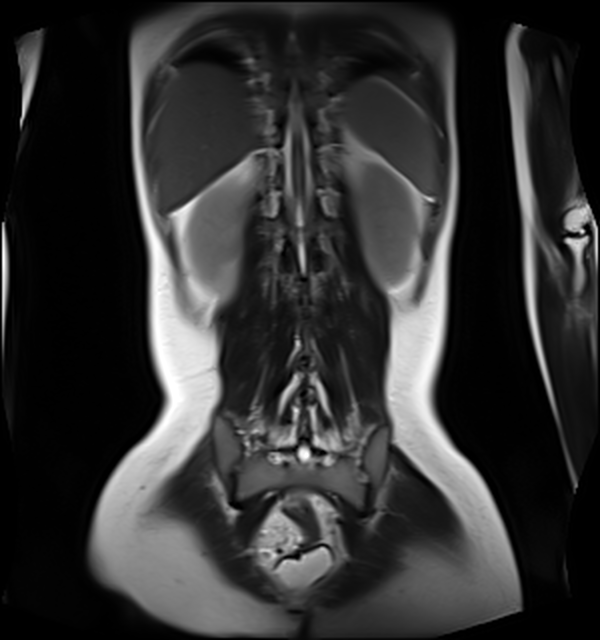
Coronal T2-weighted single-shot (HASTE) MR enterography.
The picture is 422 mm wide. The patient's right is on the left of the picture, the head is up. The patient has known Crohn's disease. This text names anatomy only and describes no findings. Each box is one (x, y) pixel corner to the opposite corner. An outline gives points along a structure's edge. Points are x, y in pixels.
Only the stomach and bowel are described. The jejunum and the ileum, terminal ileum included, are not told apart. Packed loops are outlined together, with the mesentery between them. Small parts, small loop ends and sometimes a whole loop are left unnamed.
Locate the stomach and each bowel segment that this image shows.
The rectum occupies outline 298,496 303,496 313,506 321,543 327,544 333,550 335,561 331,569 309,589 290,591 274,577 272,568 280,556 289,554 306,543 306,536 300,526 282,513 282,506 291,504.